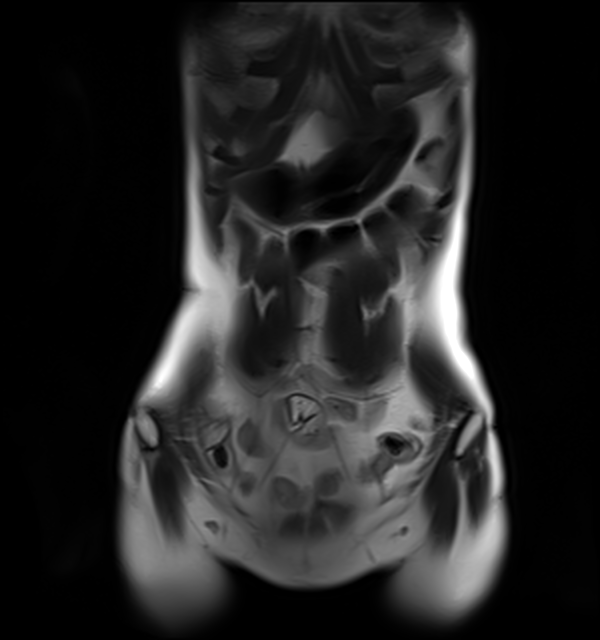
MR enterography, coronal T2-weighted HASTE.
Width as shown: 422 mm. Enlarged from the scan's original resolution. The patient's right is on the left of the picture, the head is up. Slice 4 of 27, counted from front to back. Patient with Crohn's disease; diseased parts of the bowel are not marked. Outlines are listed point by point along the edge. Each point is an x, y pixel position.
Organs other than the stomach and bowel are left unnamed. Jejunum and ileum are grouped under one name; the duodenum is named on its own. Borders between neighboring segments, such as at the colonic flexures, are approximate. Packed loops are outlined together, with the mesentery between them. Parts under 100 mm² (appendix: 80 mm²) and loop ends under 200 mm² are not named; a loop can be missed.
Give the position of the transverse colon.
Outline (402, 186) (417, 188) (423, 205) (415, 223) (393, 245) (378, 247) (362, 229) (359, 245) (353, 251) (320, 259) (299, 273) (278, 277) (267, 289) (260, 287) (257, 281) (244, 281) (242, 240) (232, 227) (234, 218) (245, 218) (255, 230) (259, 258) (266, 242) (272, 238) (285, 244) (292, 232) (302, 228) (325, 230) (342, 222) (359, 224) (368, 212) (381, 208) (386, 198).
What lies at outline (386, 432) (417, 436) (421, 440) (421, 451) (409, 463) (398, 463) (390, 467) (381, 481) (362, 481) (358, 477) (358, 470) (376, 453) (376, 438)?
Sigmoid colon.
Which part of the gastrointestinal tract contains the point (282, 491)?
Small intestine (jejunum and ileum).
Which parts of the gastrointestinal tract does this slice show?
The slice passes through the stomach on both sides of the midline, the small intestine (jejunum and ileum), the cecum to the right of the midline, the transverse colon on both sides of the midline and the sigmoid colon to the left of the midline.